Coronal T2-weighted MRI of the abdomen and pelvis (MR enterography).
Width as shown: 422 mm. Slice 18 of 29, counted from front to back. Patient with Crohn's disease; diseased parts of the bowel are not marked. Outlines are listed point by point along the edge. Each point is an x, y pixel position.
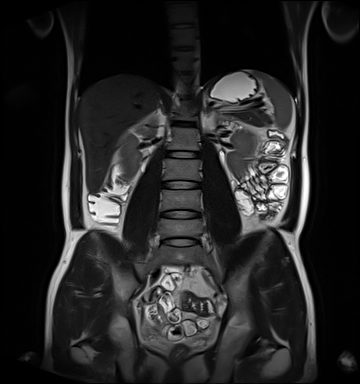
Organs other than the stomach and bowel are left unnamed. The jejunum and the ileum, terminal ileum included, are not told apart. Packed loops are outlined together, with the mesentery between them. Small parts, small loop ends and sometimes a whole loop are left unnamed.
Stomach: outline 237,70 246,71 256,79 259,86 256,94 240,103 230,103 211,98 208,92 212,85 223,75.
The small bowel lies in 2 separate regions: outline 166,268 177,271 182,276 180,284 172,292 173,301 181,310 182,318 205,318 209,322 207,328 177,340 168,339 163,328 153,323 145,314 144,295 159,283; outline 269,140 279,142 285,151 280,162 285,164 288,168 287,193 276,207 259,214 256,211 253,214 246,216 241,212 235,199 231,181 234,177 244,175 247,168 259,158 262,145.
The ascending colon occupies outline 114,164 119,165 121,170 120,177 130,185 130,190 127,199 121,203 121,213 117,225 113,230 110,230 104,228 90,216 87,208 87,195 88,193 95,193 108,180 111,167.
Descending colon, 2 separate parts: outline 280,203 282,203 281,207 277,215 272,219 260,220 258,218 260,214 264,214 269,210 276,208; outline 268,129 275,129 283,133 289,140 287,148 284,147 280,139 269,138 266,133.
The sigmoid colon lies at outline 185,290 188,290 199,297 209,298 215,305 216,312 210,316 202,316 183,310 180,304 180,295.
The rectum lies at outline 179,343 186,345 189,348 189,351 184,357 175,361 170,357 170,352 174,345.